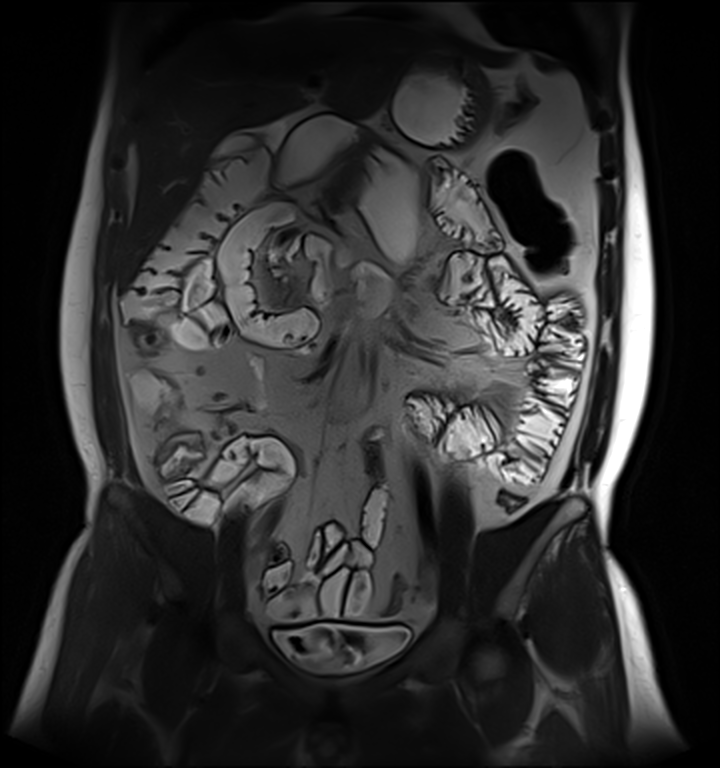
MR enterography, coronal T2-weighted HASTE.
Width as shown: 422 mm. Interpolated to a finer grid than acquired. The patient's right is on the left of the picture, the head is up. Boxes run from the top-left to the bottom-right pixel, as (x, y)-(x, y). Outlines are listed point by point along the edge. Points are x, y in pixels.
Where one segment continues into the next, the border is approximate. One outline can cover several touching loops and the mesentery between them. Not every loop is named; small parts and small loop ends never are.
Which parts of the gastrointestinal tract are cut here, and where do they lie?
The slice passes through the stomach, the duodenum, the small intestine on both sides of the midline, the ascending colon to the right of the midline, the transverse colon on both sides of the midline, the descending colon to the left of the midline and the sigmoid colon.
The stomach lies in 2 separate regions: box (348, 128)-(431, 263); box (388, 52)-(491, 151).
The duodenum is seen at box (274, 110)-(365, 185).
The small intestine appears in 4 parts: outline (276, 198) (293, 200) (297, 206) (295, 225) (302, 232) (323, 234) (333, 244) (337, 259) (346, 266) (366, 258) (377, 260) (395, 286) (391, 307) (377, 317) (368, 315) (348, 268) (326, 265) (331, 297) (317, 308) (321, 331) (311, 347) (264, 349) (239, 337) (221, 349) (203, 351) (188, 351) (170, 343) (168, 336) (152, 324) (159, 326) (166, 316) (184, 309) (188, 270) (215, 252) (238, 220) (255, 214), minus the area inside outline (258, 252) (261, 252) (261, 265) (265, 272) (265, 279) (261, 285) (254, 279) (254, 260); box (154, 430)-(299, 527); outline (372, 426) (385, 430) (381, 457) (389, 505) (383, 539) (375, 550) (371, 568) (377, 595) (384, 600) (389, 598) (385, 609) (379, 619) (369, 623) (272, 619) (258, 591) (272, 542) (281, 540) (289, 546) (297, 580) (304, 575) (304, 558) (316, 526) (337, 520) (350, 538) (358, 535) (360, 508) (372, 485) (364, 467) (362, 436); outline (434, 156) (451, 162) (477, 186) (505, 240) (505, 251) (540, 296) (567, 288) (577, 292) (585, 306) (587, 359) (577, 399) (545, 477) (529, 487) (506, 483) (473, 463) (442, 459) (431, 445) (404, 427) (404, 396) (410, 390) (423, 388) (449, 392) (462, 402) (491, 402) (509, 430) (514, 412) (530, 387) (525, 357) (502, 357) (484, 351) (480, 334) (468, 316) (436, 299) (444, 258) (456, 242) (442, 235) (430, 211) (432, 182) (428, 160).
Ascending colon, 2 separate parts: outline (212, 168) (225, 168) (230, 174) (267, 174) (265, 193) (253, 209) (229, 228) (215, 251) (187, 268) (179, 309) (158, 313) (147, 322) (161, 330) (169, 343) (155, 353) (144, 353) (136, 347) (142, 326) (126, 325) (120, 319) (122, 298) (150, 248) (192, 199) (202, 176); box (132, 370)-(181, 419).
Transverse colon, 2 separate parts: box (224, 150)-(275, 175); box (502, 80)-(539, 127).
Descending colon: outline (506, 148) (525, 150) (535, 158) (547, 195) (563, 206) (575, 228) (577, 245) (565, 275) (536, 277) (526, 267) (524, 248) (512, 239) (486, 193) (486, 166) (492, 156).
The sigmoid colon lies in 2 separate regions: outline (396, 572) (407, 582) (405, 601) (399, 613) (384, 619) (380, 614) (390, 601) (390, 584); box (494, 488)-(529, 513).